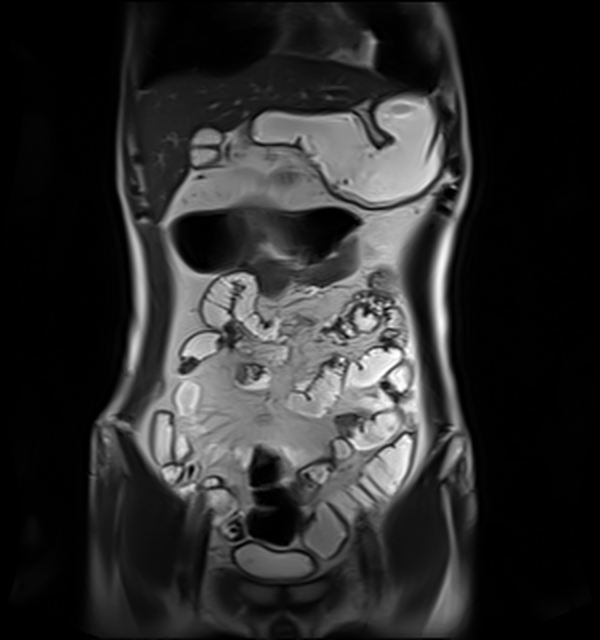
Bowel MRI (enterography), T2-weighted, coronal plane.
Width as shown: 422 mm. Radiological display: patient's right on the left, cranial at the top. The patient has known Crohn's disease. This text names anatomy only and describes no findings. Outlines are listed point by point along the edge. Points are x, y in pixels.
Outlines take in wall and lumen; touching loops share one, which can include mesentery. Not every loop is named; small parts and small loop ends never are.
The stomach lies at outline 406,90 423,92 435,102 447,138 447,157 441,177 425,195 409,203 364,209 342,201 326,189 318,172 299,149 285,145 256,145 248,137 250,118 268,106 310,112 340,108 355,110 371,130 370,106 382,96.
The small bowel lies in 6 separate regions: outline 156,410 169,410 173,414 175,431 187,436 193,457 201,466 199,479 212,474 221,476 225,485 237,494 239,505 245,512 247,535 243,539 224,539 210,525 208,512 197,493 182,499 162,479 148,445 150,418; outline 186,378 195,380 201,386 199,405 191,419 180,417 172,401 176,386; outline 348,240 355,240 357,256 357,267 351,275 330,283 319,295 309,299 296,299 291,295 279,299 263,295 257,298 257,311 264,318 279,316 289,326 291,355 285,363 272,363 272,346 256,341 251,355 220,349 191,373 178,373 178,350 182,342 194,332 206,329 198,313 198,304 214,278 230,270 249,268 260,256 313,266 331,258; outline 256,444 265,449 258,447 251,458 247,471 240,469 232,455 232,448 234,446 255,446; outline 244,362 257,362 271,370 271,383 265,391 252,393 236,383 236,370; outline 382,266 393,272 393,293 405,316 407,330 405,357 413,366 411,397 401,404 405,414 403,425 377,449 365,453 356,451 331,474 313,499 302,505 298,492 293,487 282,485 289,482 296,471 282,457 282,448 289,446 303,450 310,460 325,456 330,440 338,435 334,416 353,412 366,390 344,389 331,411 319,419 302,417 290,411 286,407 286,396 298,380 313,378 320,364 332,354 355,360 378,343 379,329 348,339 343,345 334,343 320,330 340,315 356,292 366,289 368,274.
The transverse colon lies at outline 244,202 284,210 335,204 357,212 363,218 363,225 350,233 335,253 313,265 280,253 269,243 262,243 245,267 219,273 192,271 178,257 170,241 170,222 182,212 227,208.
The descending colon occupies outline 412,428 417,430 413,467 397,493 378,503 366,491 358,472 378,448.
The sigmoid colon is seen at outline 258,448 279,454 283,464 279,483 297,492 306,516 318,500 349,484 358,474 365,491 379,505 355,522 349,539 331,559 320,559 308,551 299,537 289,545 272,545 256,539 246,529 246,516 254,507 248,468.